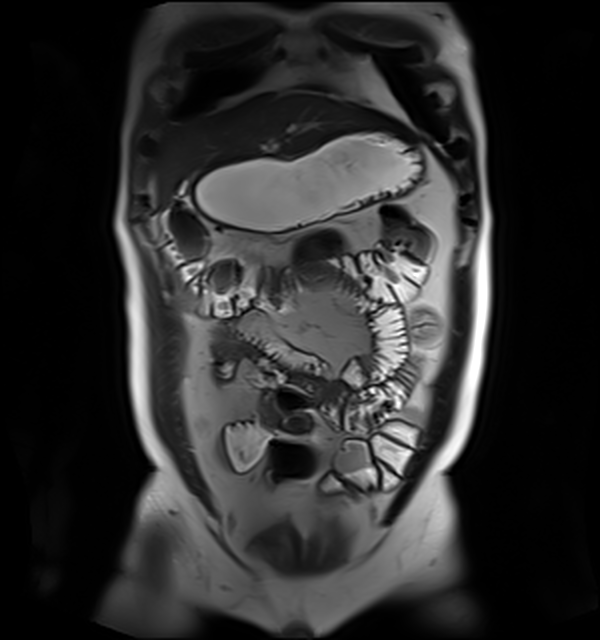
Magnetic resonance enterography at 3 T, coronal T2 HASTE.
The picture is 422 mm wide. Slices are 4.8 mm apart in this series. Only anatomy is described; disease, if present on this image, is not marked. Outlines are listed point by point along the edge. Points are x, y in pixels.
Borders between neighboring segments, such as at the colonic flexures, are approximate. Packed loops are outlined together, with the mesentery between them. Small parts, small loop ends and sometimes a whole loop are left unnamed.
Seen on this image: the stomach on both sides of the midline, the small bowel on both sides of the midline, the transverse colon on both sides of the midline, the descending colon to the left of the midline and the sigmoid colon.
Stomach: outline (354, 130) (387, 130) (417, 144) (425, 154) (423, 181) (409, 195) (378, 201) (353, 213) (336, 215) (321, 223) (273, 235) (218, 227) (190, 201) (190, 184) (214, 166) (262, 154) (293, 158) (328, 138).
Small bowel: outline (310, 262) (333, 264) (348, 276) (390, 280) (415, 278) (422, 268) (429, 268) (429, 277) (419, 297) (406, 303) (405, 309) (416, 306) (433, 308) (439, 314) (439, 333) (433, 341) (413, 346) (413, 353) (423, 358) (421, 377) (403, 409) (380, 419) (365, 437) (332, 431) (297, 387) (276, 387) (269, 394) (267, 413) (279, 430) (277, 437) (269, 442) (265, 457) (251, 471) (238, 475) (226, 465) (220, 449) (220, 430) (228, 422) (258, 415) (260, 392) (248, 381) (256, 373) (256, 366) (247, 357) (242, 357) (233, 381) (223, 385) (214, 381) (210, 344) (218, 320) (202, 319) (188, 311) (182, 301) (184, 288) (197, 284) (214, 292) (229, 292) (240, 284) (265, 282) (286, 266) (297, 268), not counting the area inside outline (322, 282) (329, 282) (351, 300) (355, 313) (365, 320) (371, 340) (369, 351) (348, 357) (335, 377) (330, 375) (332, 366) (317, 353) (304, 351) (283, 337) (266, 337) (258, 329) (262, 316) (270, 312) (287, 312) (292, 307) (294, 294).
The transverse colon lies in 2 separate regions: outline (180, 198) (195, 208) (209, 230) (211, 249) (207, 257) (210, 262) (222, 258) (257, 260) (277, 271) (265, 281) (240, 283) (229, 291) (214, 291) (197, 283) (185, 287) (178, 285) (158, 253) (158, 216); outline (384, 202) (405, 206) (437, 238) (429, 267) (422, 267) (415, 277) (390, 279) (348, 275) (333, 263) (317, 261) (297, 267) (292, 265) (294, 242) (302, 234) (320, 228) (335, 228) (341, 232) (345, 249) (352, 254) (371, 250) (380, 239) (378, 206).
The descending colon occupies outline (388, 420) (403, 420) (421, 428) (407, 473) (403, 477) (390, 473) (366, 451) (368, 436) (379, 434) (380, 424).
Sigmoid colon, 3 separate parts: outline (276, 438) (313, 446) (319, 454) (315, 473) (307, 479) (286, 481) (275, 487) (268, 485) (262, 474) (268, 461) (268, 446); outline (280, 386) (293, 386) (307, 398) (309, 411) (315, 420) (315, 427) (309, 433) (290, 435) (274, 425) (268, 413) (268, 400); outline (352, 436) (367, 438) (365, 451) (371, 459) (396, 478) (401, 478) (401, 483) (393, 491) (360, 495) (359, 499) (347, 495) (326, 497) (318, 493) (318, 480) (332, 467) (332, 458) (340, 449) (342, 440).